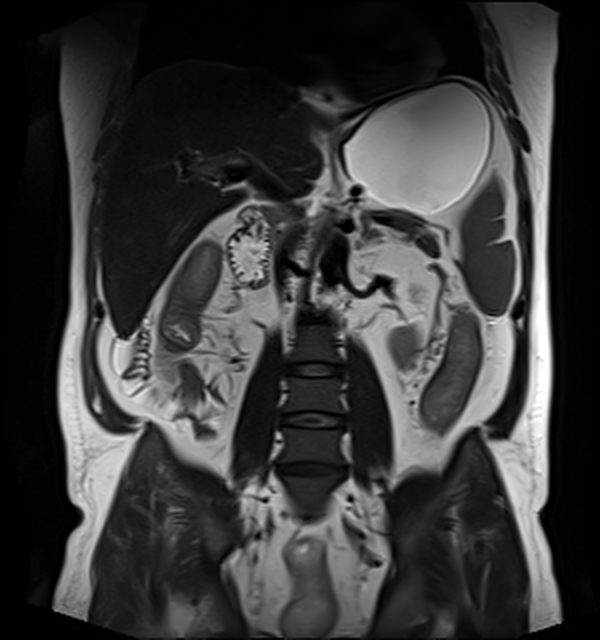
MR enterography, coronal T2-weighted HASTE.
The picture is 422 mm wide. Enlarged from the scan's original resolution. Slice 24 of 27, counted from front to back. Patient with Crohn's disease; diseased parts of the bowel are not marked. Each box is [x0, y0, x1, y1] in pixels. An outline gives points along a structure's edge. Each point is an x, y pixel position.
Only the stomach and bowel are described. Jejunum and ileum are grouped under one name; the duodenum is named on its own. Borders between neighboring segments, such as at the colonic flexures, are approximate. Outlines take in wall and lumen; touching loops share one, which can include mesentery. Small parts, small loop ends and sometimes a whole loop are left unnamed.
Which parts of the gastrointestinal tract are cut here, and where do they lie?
The stomach occupies box [338, 80, 493, 217].
The duodenum is seen at box [226, 204, 273, 289].
The small bowel lies at outline 142,320 149,322 147,335 151,363 147,369 151,372 151,379 147,387 152,392 159,390 164,396 176,395 176,390 182,385 178,377 180,362 197,366 204,388 222,374 229,376 229,403 223,410 221,429 215,439 198,441 192,420 187,415 182,413 177,421 158,419 134,405 132,398 120,391 120,382 112,373 112,344 116,338 137,332.
Cecum: box [154, 340, 177, 383].
The ascending colon lies at box [156, 240, 223, 353].
Descending colon: outline 460,308 469,308 477,314 483,361 455,425 443,435 432,435 418,419 418,398 422,386 444,359 450,316.
The sigmoid colon is seen at outline 296,536 315,536 327,542 327,559 312,557 303,563 290,563 284,569 282,550.
The rectum lies at box [280, 558, 337, 639].